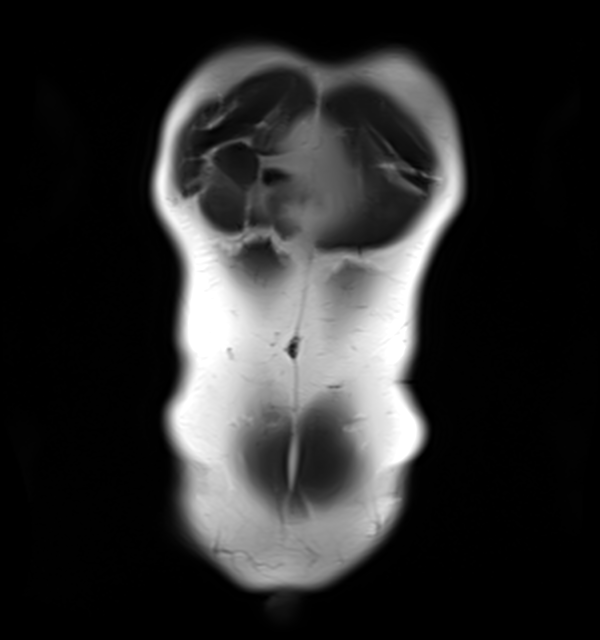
Coronal T2-weighted single-shot (HASTE) MR enterography.
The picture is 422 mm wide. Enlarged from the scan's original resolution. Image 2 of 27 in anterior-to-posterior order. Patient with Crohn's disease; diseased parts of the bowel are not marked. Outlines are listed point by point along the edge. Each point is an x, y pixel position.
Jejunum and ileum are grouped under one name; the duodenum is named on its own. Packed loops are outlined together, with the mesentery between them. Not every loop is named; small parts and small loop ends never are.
{"transverse colon": "outline 230,144 243,144 257,156 255,175 245,187 236,185 234,178 214,161 216,150"}